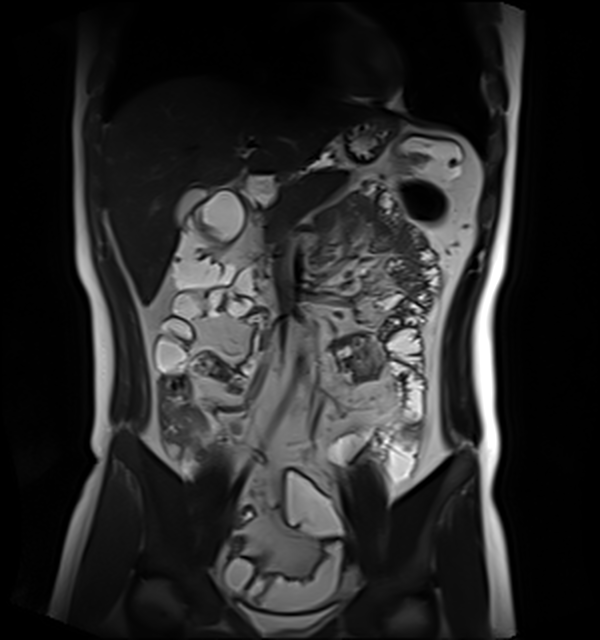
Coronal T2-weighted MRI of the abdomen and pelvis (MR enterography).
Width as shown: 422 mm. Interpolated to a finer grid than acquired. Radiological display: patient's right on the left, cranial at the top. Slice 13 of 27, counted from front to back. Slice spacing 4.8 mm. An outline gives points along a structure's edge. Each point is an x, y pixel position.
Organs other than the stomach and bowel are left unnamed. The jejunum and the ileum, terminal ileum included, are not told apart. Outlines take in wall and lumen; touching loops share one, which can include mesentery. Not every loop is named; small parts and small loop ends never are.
Seen on this image: the stomach, the duodenum, the small intestine on both sides of the midline, the cecum to the right of the midline, the transverse colon on both sides of the midline, the descending colon to the left of the midline and the sigmoid colon.
The stomach lies in 2 separate regions: outline (324, 148) (333, 148) (337, 152) (337, 165) (329, 169) (310, 171) (284, 183) (280, 189) (278, 172) (301, 168); outline (374, 114) (393, 116) (399, 124) (399, 131) (373, 163) (358, 165) (346, 157) (342, 136) (350, 124).
The duodenum is seen at outline (248, 172) (277, 172) (279, 199) (273, 207) (265, 211) (252, 211) (236, 189) (236, 184).
Small intestine, 6 separate parts: outline (246, 266) (257, 268) (261, 276) (259, 301) (269, 310) (257, 393) (230, 393) (225, 383) (193, 371) (183, 375) (162, 375) (158, 379) (160, 372) (152, 361) (152, 344) (158, 335) (160, 322) (170, 313) (172, 298) (184, 290) (207, 292) (212, 288) (227, 288) (232, 285) (238, 270), excluding the area inside outline (222, 314) (251, 328) (249, 351) (241, 361) (233, 365) (211, 349) (200, 349) (193, 355) (190, 353) (196, 341) (194, 322) (202, 318) (219, 318); outline (186, 402) (199, 408) (207, 418) (207, 429) (199, 434) (201, 453) (191, 479) (180, 475) (178, 462) (170, 459) (164, 451) (169, 452) (178, 445) (174, 424); outline (234, 536) (245, 538) (241, 553) (255, 558) (264, 572) (281, 572) (292, 578) (308, 577) (320, 559) (322, 542) (343, 538) (345, 569) (341, 585) (331, 599) (313, 611) (268, 613) (256, 609) (241, 595) (228, 589) (222, 579); outline (246, 504) (251, 504) (257, 515) (249, 523) (238, 527) (238, 512); outline (384, 424) (393, 424) (399, 430) (387, 452) (389, 477) (379, 463) (365, 459) (347, 467) (332, 465) (326, 459) (326, 448) (336, 436) (348, 430) (375, 428); outline (364, 180) (377, 180) (391, 190) (403, 217) (427, 236) (429, 245) (439, 256) (437, 263) (443, 276) (443, 289) (421, 328) (425, 367) (412, 367) (386, 351) (378, 328) (388, 314) (378, 309) (374, 300) (382, 292) (398, 289) (384, 269) (392, 254) (370, 253) (368, 244) (372, 224) (363, 217) (350, 219) (338, 207).
The cecum lies at outline (162, 376) (185, 376) (191, 382) (191, 395) (185, 400) (173, 424) (177, 445) (169, 451) (160, 443) (158, 380).
The transverse colon lies in 2 separate regions: outline (220, 188) (233, 190) (247, 210) (247, 221) (241, 235) (219, 258) (220, 262) (235, 266) (233, 281) (211, 289) (176, 289) (170, 272) (182, 218) (192, 206) (203, 202); outline (408, 132) (457, 138) (465, 150) (465, 171) (455, 181) (414, 181) (398, 193) (398, 180) (404, 176) (398, 171) (400, 160) (392, 148).
The descending colon lies at outline (422, 180) (431, 180) (434, 184) (449, 182) (441, 186) (449, 204) (447, 215) (435, 227) (414, 221) (406, 213) (400, 199) (400, 192) (406, 186).
Sigmoid colon, 2 separate parts: outline (288, 466) (295, 466) (307, 474) (333, 498) (345, 524) (345, 533) (341, 537) (320, 541) (284, 525) (280, 517) (282, 470); outline (368, 332) (383, 342) (385, 353) (394, 362) (407, 364) (423, 378) (425, 407) (419, 424) (419, 463) (407, 481) (392, 481) (388, 475) (388, 452) (400, 433) (398, 426) (401, 428) (404, 423) (402, 380) (384, 361) (379, 366) (377, 381) (361, 387) (348, 387) (346, 382) (350, 381) (350, 376) (324, 351) (328, 340).